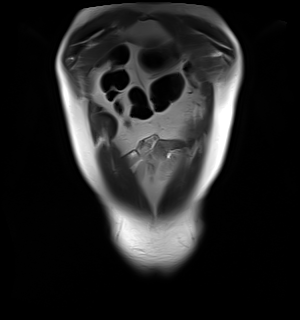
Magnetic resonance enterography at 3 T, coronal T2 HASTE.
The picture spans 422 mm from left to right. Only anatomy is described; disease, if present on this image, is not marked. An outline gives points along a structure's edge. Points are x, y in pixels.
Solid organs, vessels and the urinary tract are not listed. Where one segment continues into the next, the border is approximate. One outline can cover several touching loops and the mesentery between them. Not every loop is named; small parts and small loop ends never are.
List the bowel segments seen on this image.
The slice passes through the stomach, the jejunum/ileum on both sides of the midline and the transverse colon on both sides of the midline.
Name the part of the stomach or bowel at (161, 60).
Stomach.
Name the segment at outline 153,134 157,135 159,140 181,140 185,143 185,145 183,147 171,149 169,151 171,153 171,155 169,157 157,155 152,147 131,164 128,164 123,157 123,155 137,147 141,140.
Jejunum/ileum.
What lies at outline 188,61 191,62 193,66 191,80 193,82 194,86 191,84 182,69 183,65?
Transverse colon.